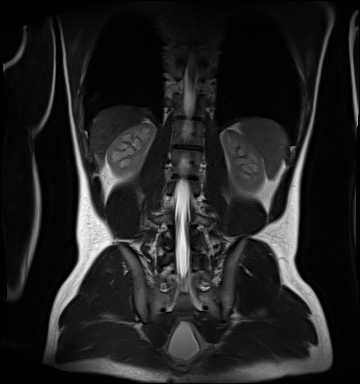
Bowel MRI (enterography), T2-weighted, coronal plane.
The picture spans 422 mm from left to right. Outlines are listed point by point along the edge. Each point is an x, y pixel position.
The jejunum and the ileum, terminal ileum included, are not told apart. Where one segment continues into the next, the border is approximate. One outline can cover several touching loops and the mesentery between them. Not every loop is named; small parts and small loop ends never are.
The rectum occupies outline 182,319 191,322 200,344 199,352 186,362 173,359 166,351 169,337 177,322.